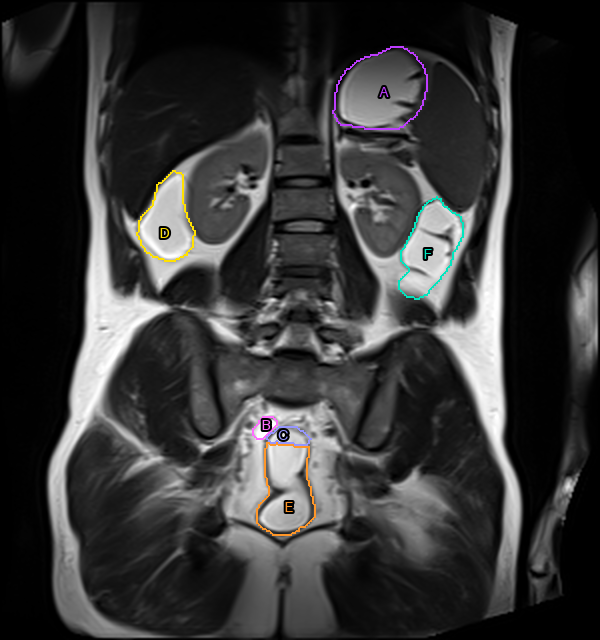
Bowel MRI (enterography), T2-weighted, coronal plane, with regions outlined and lettered.
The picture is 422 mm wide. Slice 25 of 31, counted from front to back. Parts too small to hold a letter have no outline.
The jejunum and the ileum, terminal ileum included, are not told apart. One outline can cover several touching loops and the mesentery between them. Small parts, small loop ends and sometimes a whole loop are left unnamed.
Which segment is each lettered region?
A: stomach
B: jejunum/ileum
C: sigmoid colon
D: ascending colon
E: rectum
F: descending colon